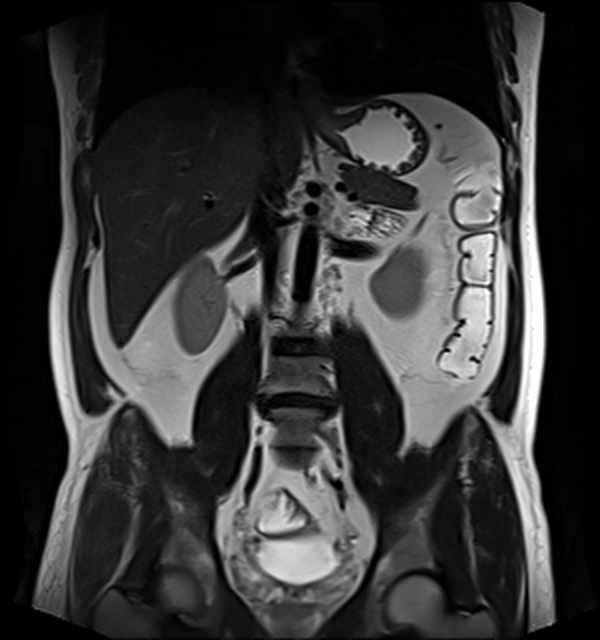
Coronal T2-weighted MRI of the abdomen and pelvis (MR enterography).
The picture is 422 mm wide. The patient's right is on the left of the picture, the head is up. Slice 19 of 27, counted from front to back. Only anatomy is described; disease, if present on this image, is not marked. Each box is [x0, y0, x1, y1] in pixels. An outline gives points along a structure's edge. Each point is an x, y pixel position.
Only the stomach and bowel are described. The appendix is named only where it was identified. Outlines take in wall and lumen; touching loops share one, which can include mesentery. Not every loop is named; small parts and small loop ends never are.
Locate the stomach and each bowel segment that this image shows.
This slice shows the stomach on the left side, the small intestine on the left side, the descending colon on the left side and the rectum.
The stomach is seen at box [326, 100, 429, 175].
The small intestine occupies box [352, 206, 405, 237].
The descending colon is seen at box [436, 162, 503, 387].
The rectum lies at box [254, 486, 315, 541].